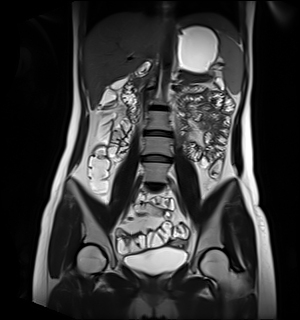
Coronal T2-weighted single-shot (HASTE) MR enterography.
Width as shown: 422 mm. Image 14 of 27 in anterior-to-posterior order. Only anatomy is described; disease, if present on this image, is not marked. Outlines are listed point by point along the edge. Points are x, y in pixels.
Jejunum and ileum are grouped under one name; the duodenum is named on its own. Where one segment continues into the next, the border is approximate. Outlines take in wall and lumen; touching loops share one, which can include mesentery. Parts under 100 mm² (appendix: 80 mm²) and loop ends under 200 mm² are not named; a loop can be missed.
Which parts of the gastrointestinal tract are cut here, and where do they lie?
Seen on this image: the stomach on the patient's left, the duodenum, the small intestine on both sides of the midline, the ascending colon on the patient's right, the transverse colon on the patient's right, the descending colon on the patient's left and the sigmoid colon on the patient's left.
Stomach: outline 194,24 211,28 219,38 219,49 216,60 208,71 200,74 179,69 176,59 175,45 178,30 182,27.
The duodenum lies at outline 145,60 151,61 152,66 144,76 135,77 132,80 133,85 137,89 137,96 140,103 140,114 138,121 136,123 132,123 126,115 126,107 120,98 120,94 129,76.
The small intestine appears in 3 parts: outline 124,117 127,117 128,120 134,125 134,130 131,136 128,152 119,162 114,163 108,156 107,143 110,140 109,137 113,127; outline 140,192 145,194 146,201 155,196 171,197 174,200 175,208 170,219 173,225 171,229 172,238 156,248 147,248 135,253 121,254 116,249 115,232 117,228 121,228 130,235 139,231 145,233 148,229 154,230 157,228 164,220 162,216 152,214 138,215 135,212 133,206; outline 187,85 201,85 210,89 217,87 225,95 230,96 235,103 234,109 230,116 231,120 224,154 215,159 205,169 196,166 187,157 182,147 184,138 179,132 180,120 177,116 178,110 176,107 176,100 178,97 185,94 181,91 181,89, minus the area inside outline 189,121 191,121 196,127 203,132 202,134 202,141 204,144 203,147 198,144 194,140 188,140 187,139 189,133 192,130 192,126 190,124.
The ascending colon is seen at outline 98,144 106,146 107,156 111,162 108,177 108,189 103,198 92,190 87,175 88,157 93,148.
The transverse colon is seen at outline 107,88 111,88 117,93 116,104 111,108 111,110 115,112 117,115 112,123 108,137 109,140 105,143 101,141 101,138 96,136 96,132 100,118 100,114 97,112 97,106 103,92.
The descending colon appears in 2 parts: outline 224,155 224,161 220,176 210,176 208,173 210,165 215,160; outline 216,77 220,77 222,79 222,81 225,87 225,91 227,94 226,94 224,91 221,90 215,85 214,80.
The sigmoid colon occupies outline 179,222 183,222 190,230 190,236 186,240 173,236 173,229.